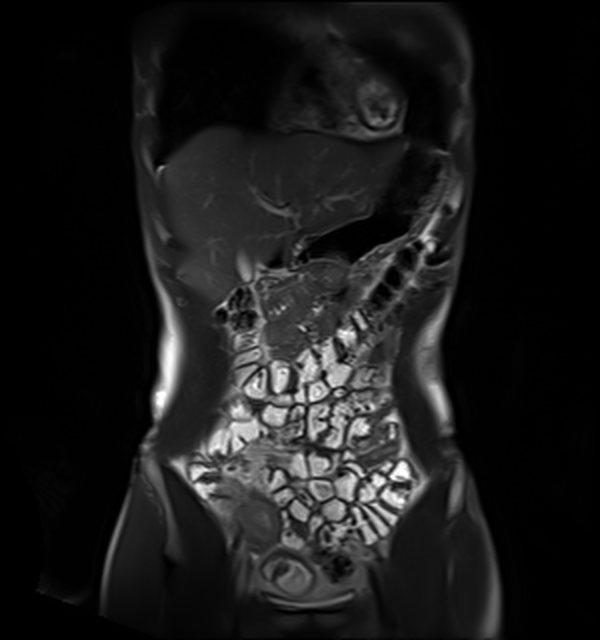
MR enterography, coronal T2-weighted HASTE.
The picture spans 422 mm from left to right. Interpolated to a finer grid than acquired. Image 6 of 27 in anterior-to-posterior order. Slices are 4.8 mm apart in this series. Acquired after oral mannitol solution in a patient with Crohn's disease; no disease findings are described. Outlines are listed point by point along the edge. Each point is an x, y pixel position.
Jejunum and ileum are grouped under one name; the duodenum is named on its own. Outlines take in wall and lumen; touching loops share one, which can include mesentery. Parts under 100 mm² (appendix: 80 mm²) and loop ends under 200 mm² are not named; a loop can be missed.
{"stomach": "outline 412,152 443,158 447,164 443,191 433,213 413,239 359,265 348,265 339,259 318,259 297,269 290,267 294,244 302,234 345,224 363,214 376,198 399,188 406,177 406,158", "small intestine": "outline 382,322 383,329 377,332 379,365 385,374 383,385 391,394 399,426 397,453 389,470 389,483 379,497 359,505 348,505 345,517 317,526 313,547 304,547 297,552 315,574 313,587 299,597 290,597 260,573 260,564 278,546 264,547 261,557 254,559 242,535 242,526 210,497 212,490 206,485 206,480 212,474 221,474 222,470 208,455 204,440 214,426 228,421 227,417 222,417 222,406 232,398 239,396 252,404 261,404 273,400 272,396 301,388 321,376 330,364 349,354 368,332, not counting the area inside outline 262,438 267,438 277,452 257,474 255,481 263,493 255,489 248,491 246,482 251,482 252,476 246,460 238,457 248,444; outline 318,260 343,266 348,278 367,276 369,283 363,288 363,297 347,314 343,325 326,335 311,351 295,357 270,357 264,335 268,324 262,319 256,280 285,280 298,268", "ascending colon": "outline 198,444 207,450 207,455 215,466 215,473 207,479 200,477 196,481 186,473 186,460", "transverse colon": "outline 444,204 451,204 453,211 447,217 439,216 443,227 437,251 421,254 419,265 405,276 379,325 368,331 349,353 330,363 321,375 301,387 272,395 261,403 252,403 244,397 234,379 230,328 216,315 218,302 232,288 247,284 253,290 259,343 263,348 262,364 270,358 295,358 307,354 344,325 348,314 368,295 372,284 382,281 384,270 392,261 392,252 409,244 416,234 423,238 432,222 438,219 438,212", "sigmoid colon": "outline 398,458 409,460 417,481 411,488 397,525 387,537 369,546 373,552 371,559 354,561 355,569 351,575 330,581 322,569 322,562 310,559 318,526 345,518 348,506 359,506 379,498 390,483 390,470"}